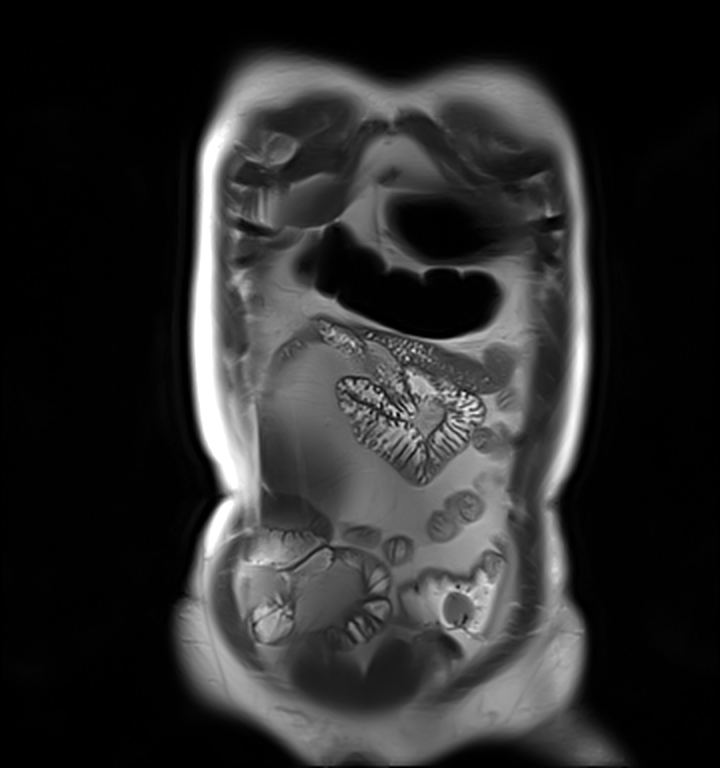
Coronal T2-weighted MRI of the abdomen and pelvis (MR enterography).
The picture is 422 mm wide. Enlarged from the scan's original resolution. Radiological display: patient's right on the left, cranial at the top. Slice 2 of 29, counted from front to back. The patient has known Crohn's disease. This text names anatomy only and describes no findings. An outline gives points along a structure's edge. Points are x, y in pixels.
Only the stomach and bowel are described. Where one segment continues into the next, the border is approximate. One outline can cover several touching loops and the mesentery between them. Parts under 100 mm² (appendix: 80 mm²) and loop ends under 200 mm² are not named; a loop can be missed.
Stomach: outline (394, 194) (435, 194) (478, 208) (495, 208) (509, 216) (515, 227) (505, 247) (493, 255) (465, 263) (424, 263) (394, 239) (386, 223) (384, 206).
The small intestine lies in 5 separate regions: outline (276, 492) (301, 496) (332, 524) (383, 530) (383, 539) (375, 547) (362, 547) (345, 539) (329, 540) (330, 546) (355, 548) (375, 558) (389, 572) (387, 597) (391, 602) (391, 617) (369, 641) (349, 649) (330, 649) (322, 637) (328, 628) (341, 628) (346, 616) (364, 597) (364, 580) (359, 567) (336, 561) (319, 573) (296, 571) (286, 577) (273, 567) (260, 567) (246, 561) (244, 552) (248, 540) (268, 529) (262, 521) (264, 508); outline (278, 592) (293, 598) (295, 625) (289, 637) (275, 645) (266, 645) (252, 633) (250, 610); outline (316, 316) (421, 340) (476, 360) (482, 359) (484, 346) (490, 340) (519, 348) (523, 355) (519, 367) (513, 370) (513, 385) (521, 407) (500, 411) (495, 393) (481, 396) (487, 408) (483, 425) (489, 428) (501, 420) (509, 434) (511, 451) (503, 459) (492, 461) (489, 453) (468, 445) (427, 485) (408, 483) (389, 463) (356, 441) (348, 418) (338, 407) (334, 393) (338, 378) (348, 374) (372, 377) (353, 355) (348, 357) (331, 345) (312, 341) (305, 355) (285, 373) (279, 377) (270, 375) (274, 352) (303, 332), excluding the area inside outline (370, 344) (377, 344) (385, 348) (393, 358) (395, 365) (388, 367) (380, 359) (380, 356) (371, 347) (368, 347) and outline (426, 404) (439, 404) (443, 413) (433, 429) (424, 435) (416, 425) (416, 416); outline (392, 536) (405, 536) (413, 542) (413, 551) (403, 563) (392, 563) (384, 551) (386, 540); outline (462, 490) (469, 490) (483, 500) (485, 509) (481, 517) (471, 523) (460, 523) (451, 539) (430, 539) (426, 533) (430, 516) (436, 510) (443, 510) (444, 502).
The transverse colon is seen at outline (334, 222) (349, 226) (362, 244) (377, 250) (390, 266) (412, 270) (449, 266) (495, 276) (503, 290) (497, 317) (487, 329) (461, 339) (428, 339) (346, 311) (304, 283) (294, 269) (304, 248).
Sigmoid colon: outline (494, 540) (501, 540) (505, 546) (509, 571) (485, 635) (474, 637) (459, 627) (410, 627) (400, 621) (398, 588) (402, 584) (415, 580) (426, 568) (465, 576).